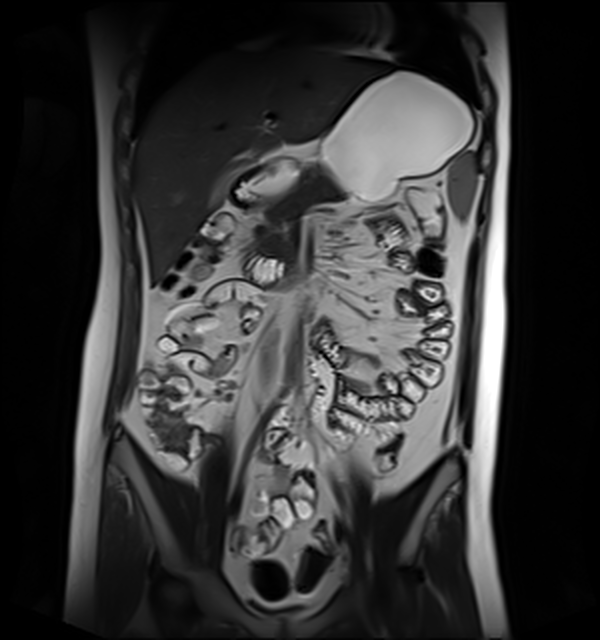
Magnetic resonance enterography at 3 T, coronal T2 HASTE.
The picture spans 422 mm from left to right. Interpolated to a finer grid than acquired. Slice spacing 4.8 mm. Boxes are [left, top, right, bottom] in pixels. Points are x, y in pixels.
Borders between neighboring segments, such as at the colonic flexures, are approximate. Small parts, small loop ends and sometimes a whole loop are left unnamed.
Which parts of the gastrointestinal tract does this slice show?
Seen on this image: the stomach on both sides, the duodenum, the small intestine (jejunum and ileum) on both sides, the appendix on the right side, the cecum on the right side, the ascending colon on the right side, the transverse colon on the right side, the descending colon on the left side and the sigmoid colon.
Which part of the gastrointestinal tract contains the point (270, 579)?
Sigmoid colon.
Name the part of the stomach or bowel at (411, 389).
Small intestine (jejunum and ileum).
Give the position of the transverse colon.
Box [200, 212, 239, 241].
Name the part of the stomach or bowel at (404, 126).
Stomach.